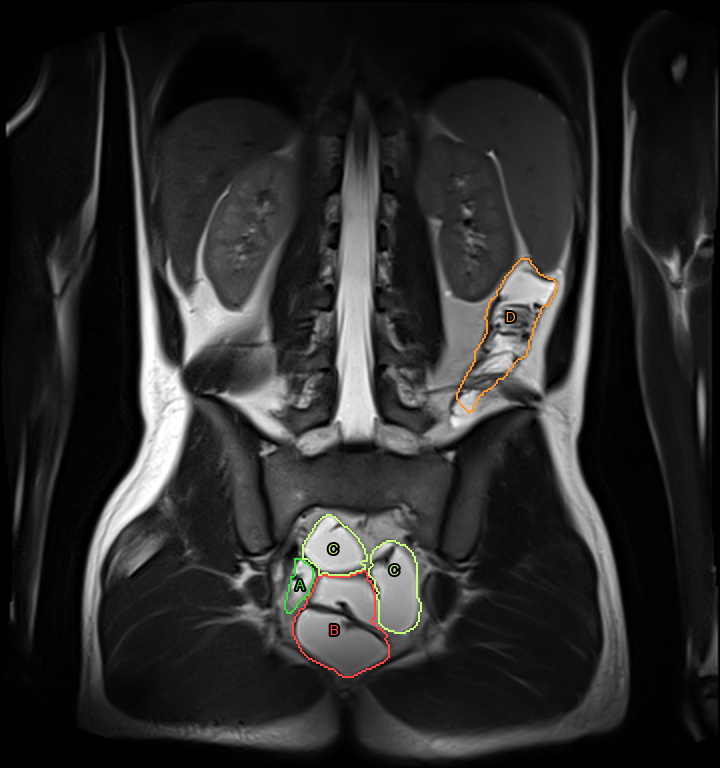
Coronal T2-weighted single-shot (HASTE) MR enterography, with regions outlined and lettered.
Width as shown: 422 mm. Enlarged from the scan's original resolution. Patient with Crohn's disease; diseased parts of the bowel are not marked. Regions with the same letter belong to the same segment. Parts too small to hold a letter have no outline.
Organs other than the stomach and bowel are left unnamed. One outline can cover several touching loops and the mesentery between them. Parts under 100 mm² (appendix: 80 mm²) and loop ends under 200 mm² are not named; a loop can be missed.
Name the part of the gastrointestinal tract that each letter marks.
A: small bowel
B: rectum
C: sigmoid colon
D: descending colon